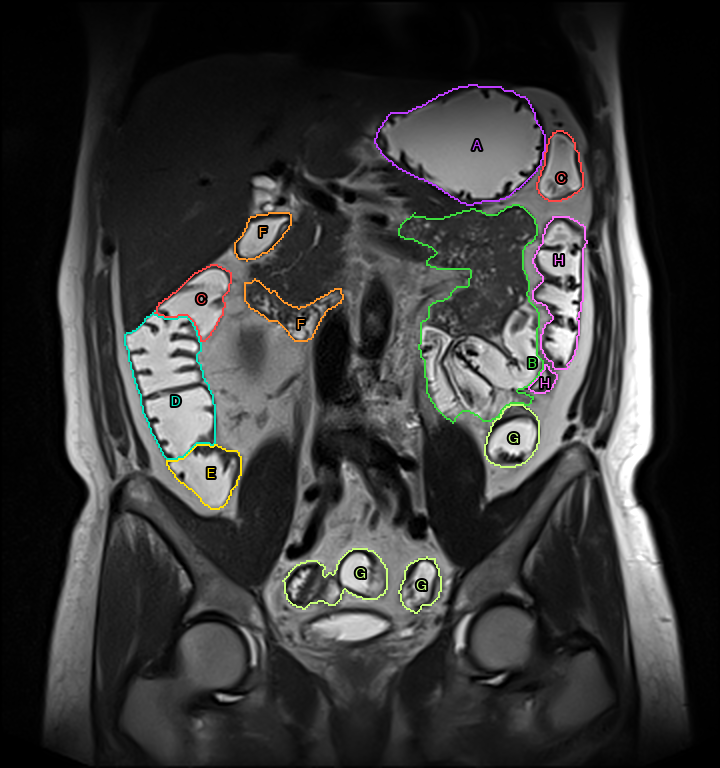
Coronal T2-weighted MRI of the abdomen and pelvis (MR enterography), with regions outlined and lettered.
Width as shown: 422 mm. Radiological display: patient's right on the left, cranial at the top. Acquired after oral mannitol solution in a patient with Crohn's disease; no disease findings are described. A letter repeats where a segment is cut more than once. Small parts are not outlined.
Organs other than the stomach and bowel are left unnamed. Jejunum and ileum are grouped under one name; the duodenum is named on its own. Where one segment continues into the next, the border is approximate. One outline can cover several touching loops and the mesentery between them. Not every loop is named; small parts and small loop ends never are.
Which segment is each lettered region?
A: stomach
B: jejunum/ileum
C: transverse colon
D: ascending colon
E: cecum
F: duodenum
G: sigmoid colon
H: descending colon